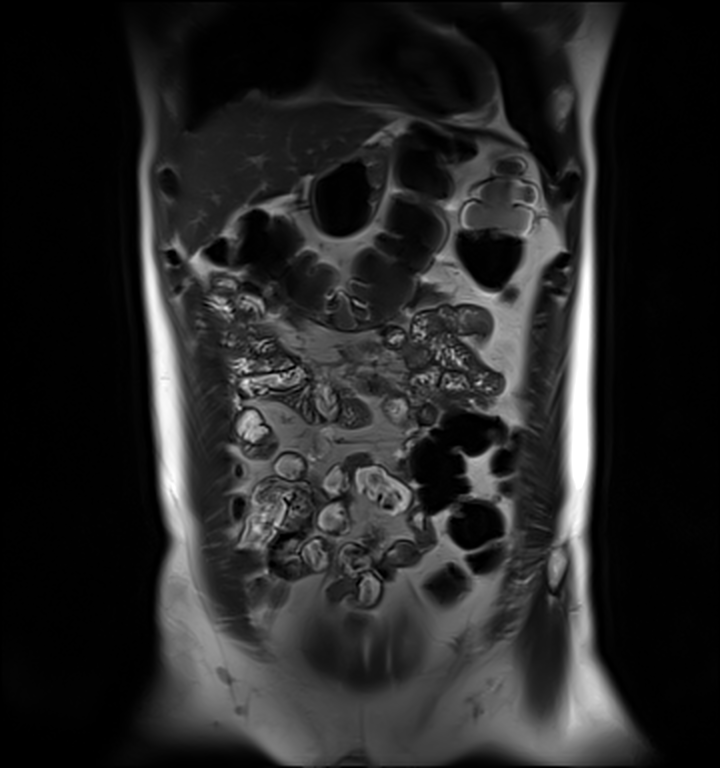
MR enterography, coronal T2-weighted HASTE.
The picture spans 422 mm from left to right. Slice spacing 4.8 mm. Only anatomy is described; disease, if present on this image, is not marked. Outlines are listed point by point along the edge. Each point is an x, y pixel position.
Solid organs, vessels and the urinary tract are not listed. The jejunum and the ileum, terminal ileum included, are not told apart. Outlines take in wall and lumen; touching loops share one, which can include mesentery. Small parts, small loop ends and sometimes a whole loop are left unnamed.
The slice passes through the stomach, the small bowel on both sides, the transverse colon on both sides, the descending colon on the left side and the sigmoid colon on the left side.
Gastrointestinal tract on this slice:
- Stomach: outline 380,138 393,138 393,179 387,184 375,217 353,237 324,235 304,207 310,182 330,164
- Small bowel: outline 216,272 235,276 242,290 261,298 269,310 265,321 283,347 334,382 342,381 336,366 344,358 355,358 360,346 375,340 376,332 382,328 407,320 434,290 443,292 452,304 481,304 493,314 495,327 489,341 471,345 488,366 505,376 505,389 487,413 475,409 446,411 441,425 430,427 427,435 413,446 409,473 419,486 417,501 423,513 431,516 437,541 415,565 400,569 385,584 383,599 373,609 328,603 322,593 323,573 312,573 290,583 287,599 277,607 250,599 248,580 252,576 234,547 234,534 248,515 248,492 270,473 270,460 248,459 232,445 226,350 218,341 218,324 204,303 210,278, not counting the area inside outline 360,394 379,398 383,415 403,430 403,439 393,454 393,465 386,467 369,453 360,451 328,467 321,477 310,477 312,460 305,455 291,449 278,449 278,438 272,426 257,407 248,403 256,398 275,400 308,424 322,428 333,424 346,430 359,430 372,423 372,410 and outline 356,498 375,504 390,516 405,516 411,537 392,541 376,555 374,552 382,541 382,532 377,527 370,527 359,539 346,541 336,549 330,538 341,536 350,527 350,504
- Transverse colon: outline 412,122 423,122 436,130 479,130 485,132 485,137 477,142 475,157 449,168 455,180 455,191 449,200 449,241 437,254 435,289 409,315 359,333 342,333 315,323 296,327 263,295 244,283 241,271 214,265 202,257 202,250 216,238 234,237 238,216 261,208 293,220 303,234 303,247 349,276 354,256 371,246 376,234 384,229 388,204 392,196 402,191 392,175 392,140; outline 510,146 515,146 525,158 525,175 533,178 539,188 539,209 525,236 521,265 511,281 495,293 488,293 472,281 454,257 452,236 460,227 458,208 468,197 470,186 490,173 492,154
- Descending colon: outline 508,436 508,442 519,444 521,457 517,469 509,476 515,484 515,491 504,497 498,491 498,484 504,478 490,471 490,458
- Sigmoid colon: outline 450,410 495,414 509,430 501,443 483,453 475,457 463,454 465,475 471,484 469,495 491,502 505,518 505,559 495,571 485,575 468,567 468,552 446,533 450,510 444,507 433,515 424,513 418,501 422,484 410,473 414,446 428,435 430,428 441,426 444,414; outline 450,562 467,574 469,589 453,605 438,605 424,593 422,586 430,574